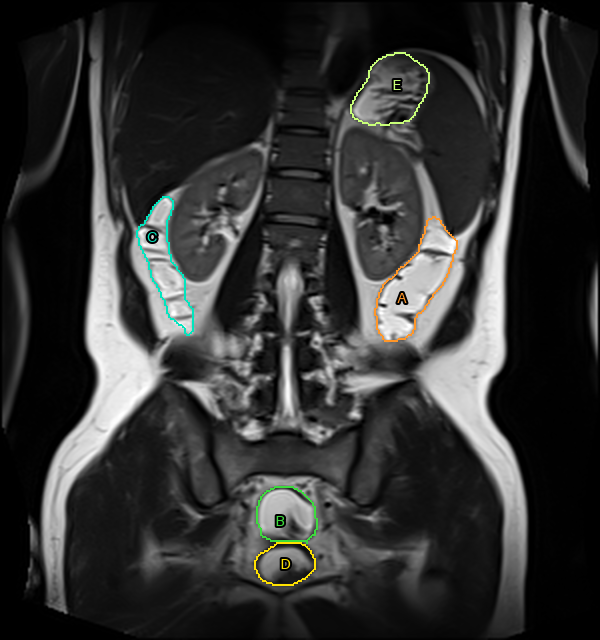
Coronal T2-weighted single-shot (HASTE) MR enterography, with regions outlined and lettered.
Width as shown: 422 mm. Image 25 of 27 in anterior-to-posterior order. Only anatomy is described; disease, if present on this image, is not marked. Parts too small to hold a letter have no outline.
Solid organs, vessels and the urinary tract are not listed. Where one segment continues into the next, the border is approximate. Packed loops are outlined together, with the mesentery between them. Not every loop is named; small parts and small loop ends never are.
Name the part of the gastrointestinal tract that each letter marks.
A: descending colon
B: sigmoid colon
C: ascending colon
D: rectum
E: stomach